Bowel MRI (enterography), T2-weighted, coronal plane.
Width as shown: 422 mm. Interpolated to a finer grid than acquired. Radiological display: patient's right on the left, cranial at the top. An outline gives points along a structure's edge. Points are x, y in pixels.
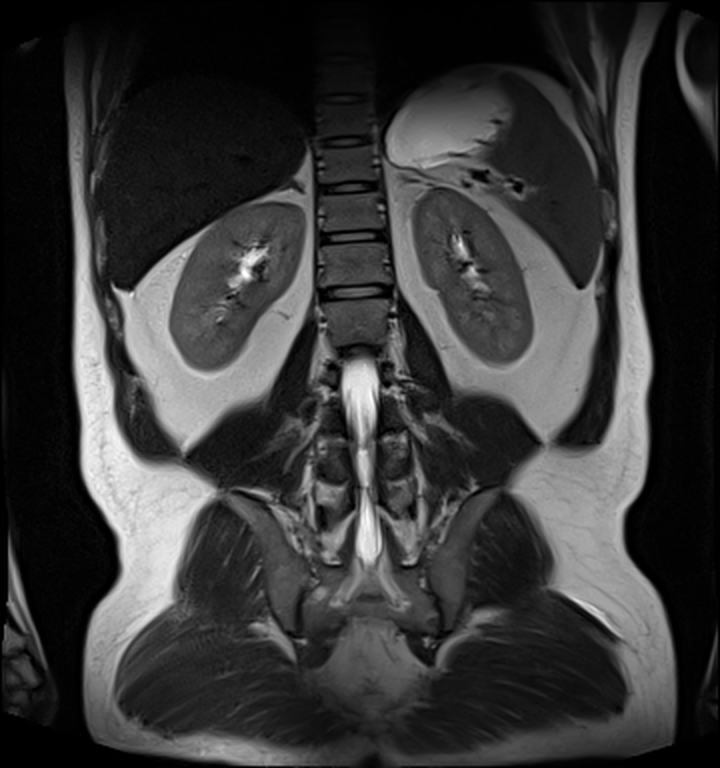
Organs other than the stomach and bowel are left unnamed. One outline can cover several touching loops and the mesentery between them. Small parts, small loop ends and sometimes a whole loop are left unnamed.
This slice shows the stomach.
Stomach: outline (446, 74) (471, 74) (493, 84) (509, 104) (509, 123) (497, 141) (477, 157) (458, 157) (425, 171) (394, 167) (382, 151) (386, 122) (416, 88).